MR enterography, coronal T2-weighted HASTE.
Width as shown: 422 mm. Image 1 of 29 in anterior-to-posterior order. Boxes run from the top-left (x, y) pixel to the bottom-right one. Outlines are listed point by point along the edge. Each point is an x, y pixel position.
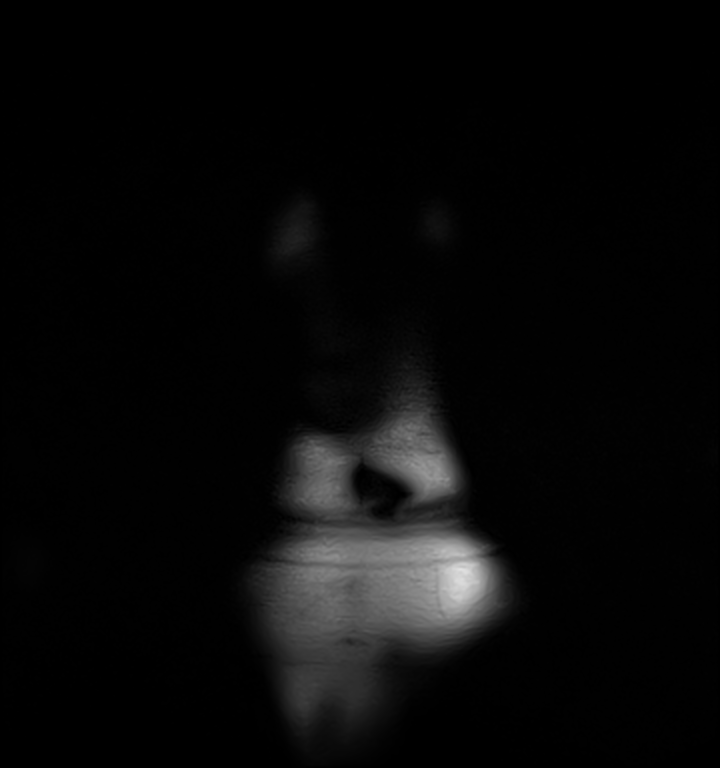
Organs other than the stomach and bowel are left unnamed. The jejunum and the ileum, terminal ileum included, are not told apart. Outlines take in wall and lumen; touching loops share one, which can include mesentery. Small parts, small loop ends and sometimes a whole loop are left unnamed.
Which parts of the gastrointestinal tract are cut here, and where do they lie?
No stomach, small bowel, colon or rectum is identified on this slice.